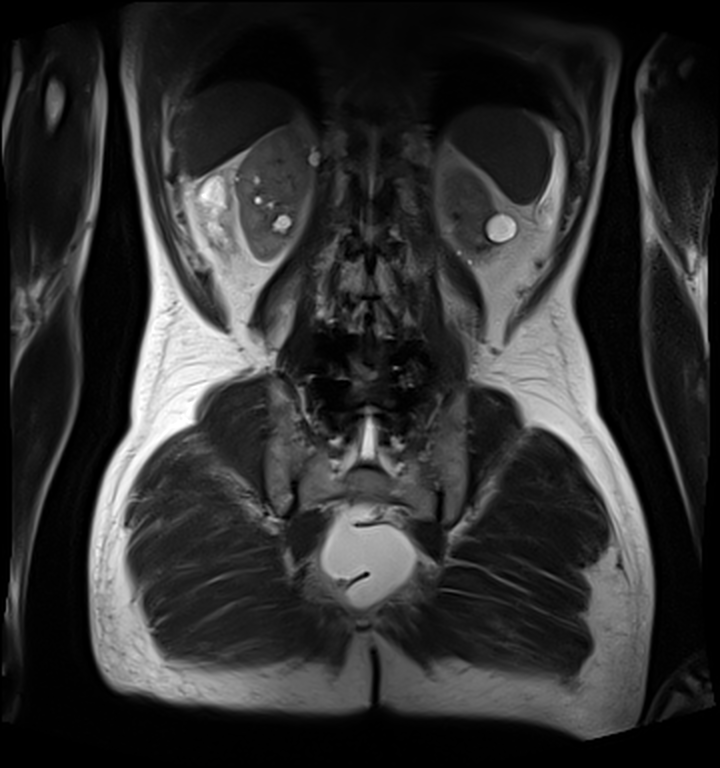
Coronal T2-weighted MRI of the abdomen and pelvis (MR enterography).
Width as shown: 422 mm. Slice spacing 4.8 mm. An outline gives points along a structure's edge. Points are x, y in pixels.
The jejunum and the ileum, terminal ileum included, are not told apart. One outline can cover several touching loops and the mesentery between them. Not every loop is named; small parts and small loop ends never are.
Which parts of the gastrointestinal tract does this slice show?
Seen on this image: the ascending colon on the patient's right, the descending colon on the patient's left and the rectum.
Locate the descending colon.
Outline (552, 130) (561, 130) (565, 136) (565, 187) (563, 201) (557, 204) (557, 221) (553, 225) (540, 225) (534, 221) (534, 210) (544, 201) (542, 194) (550, 185) (548, 152) (552, 144) (546, 136).
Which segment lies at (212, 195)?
Ascending colon.
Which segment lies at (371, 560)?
Rectum.